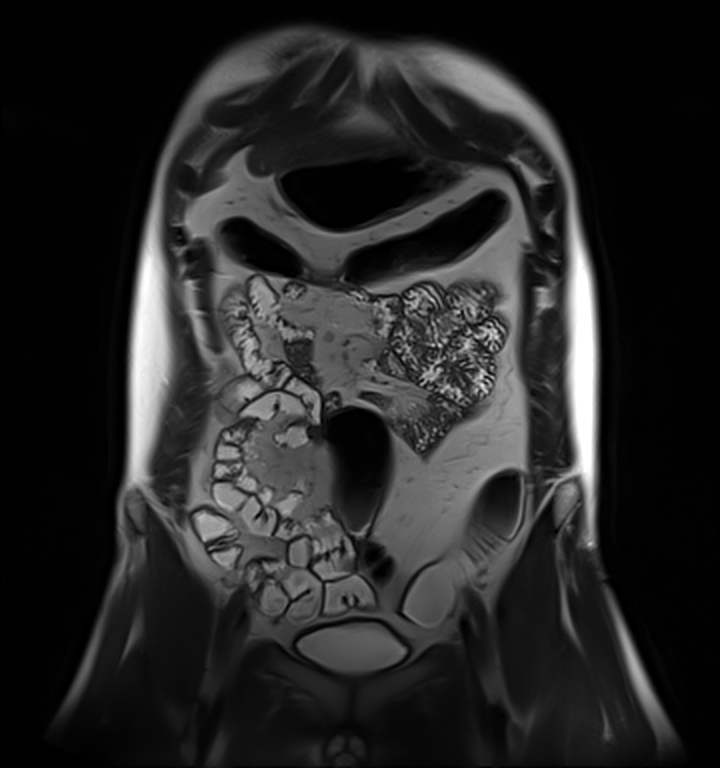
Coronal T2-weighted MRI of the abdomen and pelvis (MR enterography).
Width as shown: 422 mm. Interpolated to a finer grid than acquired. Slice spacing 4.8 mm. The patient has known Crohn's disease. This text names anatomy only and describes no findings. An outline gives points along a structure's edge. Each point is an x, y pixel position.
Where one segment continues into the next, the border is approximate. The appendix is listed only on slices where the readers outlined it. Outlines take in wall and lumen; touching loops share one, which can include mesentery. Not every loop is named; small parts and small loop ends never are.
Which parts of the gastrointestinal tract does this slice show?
Seen on this image: the stomach on both sides of the midline, the jejunum/ileum on both sides of the midline, the transverse colon on both sides of the midline, the descending colon to the left of the midline and the sigmoid colon.
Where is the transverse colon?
Outline 484,188 501,188 511,200 511,211 507,221 469,257 449,267 412,273 371,289 334,289 248,269 232,261 216,239 216,224 226,216 241,214 291,244 316,270 333,272 352,248 419,228.
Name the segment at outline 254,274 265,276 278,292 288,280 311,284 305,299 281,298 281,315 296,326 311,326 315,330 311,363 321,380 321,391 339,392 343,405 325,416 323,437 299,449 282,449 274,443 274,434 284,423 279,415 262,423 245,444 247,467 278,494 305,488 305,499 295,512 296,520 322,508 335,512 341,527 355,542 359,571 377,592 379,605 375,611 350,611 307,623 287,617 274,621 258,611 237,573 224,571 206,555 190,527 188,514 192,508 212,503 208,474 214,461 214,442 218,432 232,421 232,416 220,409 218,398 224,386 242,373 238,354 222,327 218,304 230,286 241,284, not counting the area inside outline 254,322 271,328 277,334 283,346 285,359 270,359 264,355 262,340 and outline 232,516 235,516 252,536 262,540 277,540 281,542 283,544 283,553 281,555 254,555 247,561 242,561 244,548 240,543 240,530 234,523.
Jejunum/ileum.
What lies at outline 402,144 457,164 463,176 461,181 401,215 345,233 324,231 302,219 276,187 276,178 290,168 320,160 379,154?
Stomach.